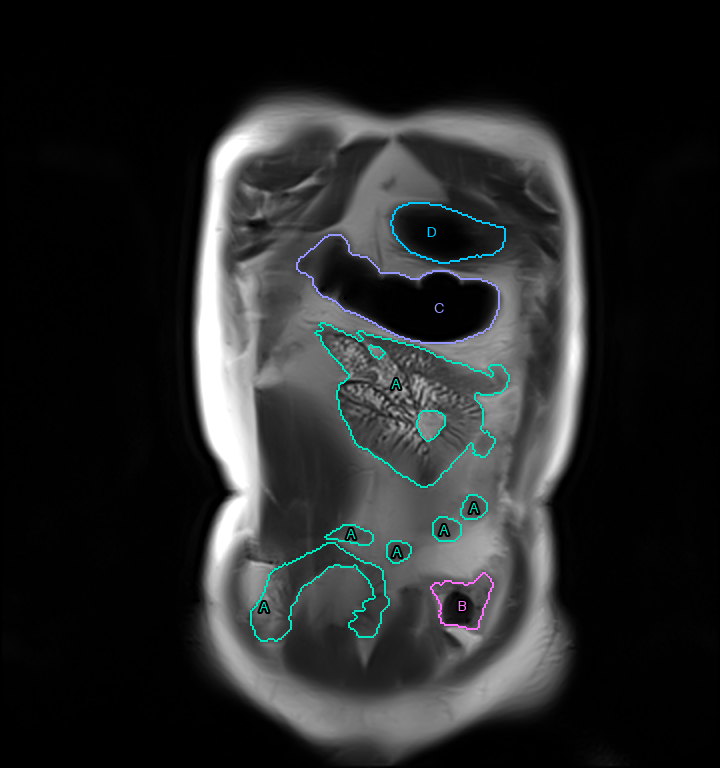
Magnetic resonance enterography at 3 T, coronal T2 HASTE, with lettered outlines.
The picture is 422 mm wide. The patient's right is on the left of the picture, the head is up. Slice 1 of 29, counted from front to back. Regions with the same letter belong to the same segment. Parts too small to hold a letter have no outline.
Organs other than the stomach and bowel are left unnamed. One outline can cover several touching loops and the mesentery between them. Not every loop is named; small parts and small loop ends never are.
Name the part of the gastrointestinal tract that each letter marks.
A: jejunum/ileum
B: sigmoid colon
C: transverse colon
D: stomach